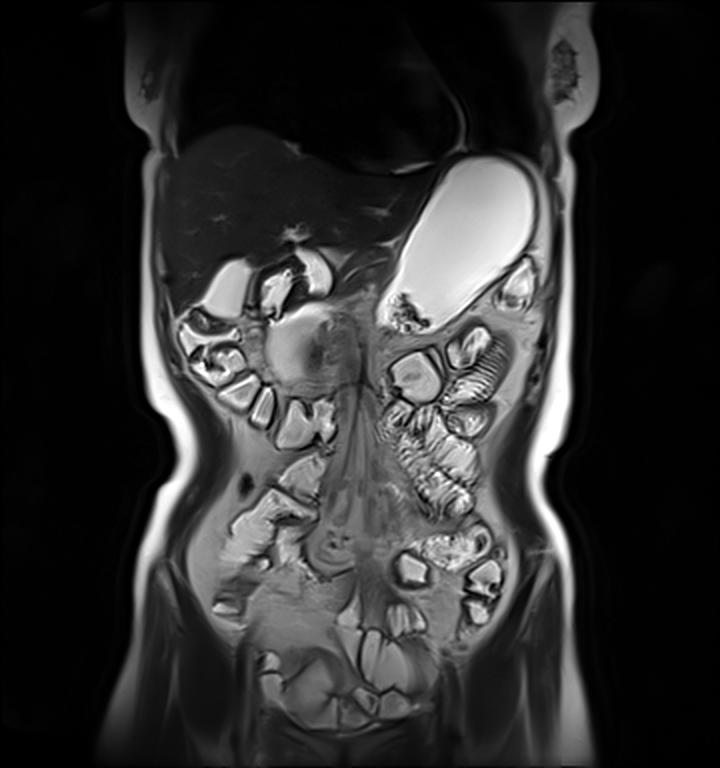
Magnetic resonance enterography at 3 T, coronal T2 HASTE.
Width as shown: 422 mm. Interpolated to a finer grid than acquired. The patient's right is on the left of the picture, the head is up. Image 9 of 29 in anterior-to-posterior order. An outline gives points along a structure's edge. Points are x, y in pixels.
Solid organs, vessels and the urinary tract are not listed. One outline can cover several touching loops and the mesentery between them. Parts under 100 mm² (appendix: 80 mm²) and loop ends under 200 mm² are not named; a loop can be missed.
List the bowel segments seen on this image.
Seen on this image: the stomach on both sides of the midline, the duodenum, the small intestine on both sides of the midline, the transverse colon on both sides of the midline, the descending colon on the patient's left and the sigmoid colon on the patient's left.
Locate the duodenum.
Outline 300,244 315,246 333,264 335,289 327,297 312,297 308,293 292,251.
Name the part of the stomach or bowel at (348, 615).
Small intestine.
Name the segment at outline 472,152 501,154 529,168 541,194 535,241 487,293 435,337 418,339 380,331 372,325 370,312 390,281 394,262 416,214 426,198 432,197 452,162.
Stomach.
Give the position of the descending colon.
Outline 496,544 501,544 507,550 505,581 492,583 475,577 466,579 462,572 487,560 488,554.
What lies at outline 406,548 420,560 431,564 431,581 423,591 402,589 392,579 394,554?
Sigmoid colon.